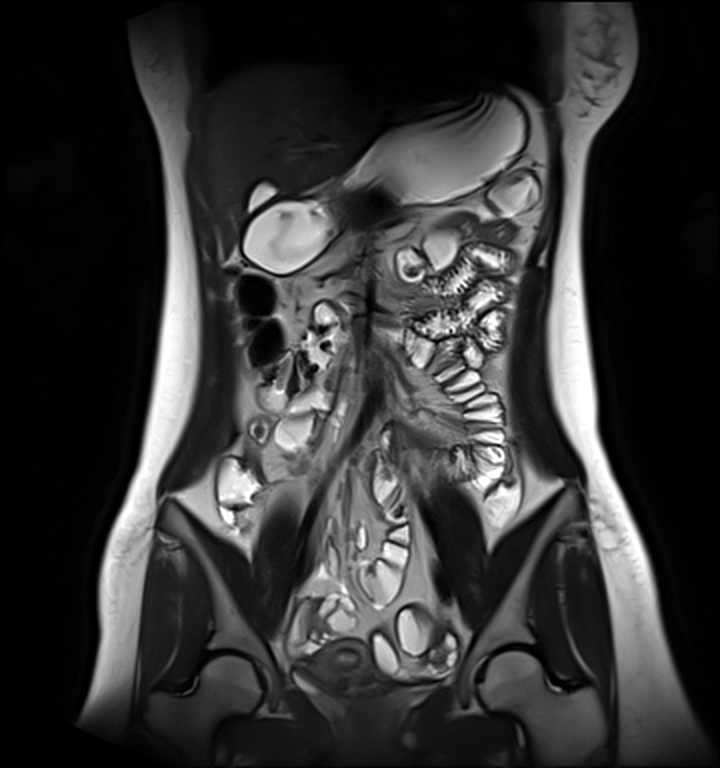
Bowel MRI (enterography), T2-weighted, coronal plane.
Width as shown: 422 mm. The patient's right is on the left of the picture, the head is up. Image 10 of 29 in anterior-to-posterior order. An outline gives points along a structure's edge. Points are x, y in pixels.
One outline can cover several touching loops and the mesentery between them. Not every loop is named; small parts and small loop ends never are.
The slice passes through the stomach on both sides, the jejunum/ileum on both sides, the cecum on the right side, the ascending colon on the right side, the transverse colon on both sides, the descending colon on the left side and the sigmoid colon.
The stomach appears in 2 parts: outline 280,196 325,198 337,228 335,239 317,261 287,277 276,277 250,265 238,249 242,226 250,214; outline 482,90 513,94 525,106 531,122 523,155 499,179 453,205 435,207 404,207 383,185 345,197 332,195 332,184 342,181 378,134 419,116 432,102 469,98.
Jejunum/ileum, 4 separate parts: outline 316,386 335,392 337,403 345,408 339,433 337,437 326,435 311,451 288,455 268,439 270,424 291,412 296,402 309,396; outline 328,544 337,550 337,577 347,586 357,606 357,625 349,637 326,645 315,655 292,657 286,651 286,630 294,606 302,598 319,598 334,589 333,581 316,581 312,577; outline 462,212 469,212 482,224 509,220 519,228 517,237 509,244 519,256 519,267 511,276 515,291 505,324 505,345 483,368 485,381 501,396 505,406 507,463 503,475 478,493 463,483 446,479 434,460 421,451 399,452 395,471 411,510 409,563 403,589 395,601 376,611 358,585 358,568 380,555 388,529 370,495 370,454 380,445 382,428 399,422 429,436 440,446 466,441 462,430 446,419 457,418 458,410 434,383 430,372 412,367 384,335 398,323 398,310 414,293 414,284 430,274 441,274 456,263 466,240 448,220; outline 374,628 387,632 399,654 401,667 395,675 378,671 372,663 368,636.
The cecum occupies outline 222,456 241,458 263,482 253,505 245,510 247,523 233,529 220,519 214,501 214,472.
The ascending colon is seen at outline 252,416 263,416 269,424 267,443 259,448 265,470 263,481 242,457 244,432.
The transverse colon appears in 3 parts: outline 228,266 259,274 277,286 275,315 283,324 285,347 290,350 298,347 314,302 322,298 333,300 347,292 363,304 361,315 343,324 349,341 331,358 325,371 315,374 315,389 305,397 294,397 275,421 258,407 254,382 246,379 238,367 238,322 232,305 232,284 224,273; outline 434,226 455,226 461,232 463,239 457,259 437,273 428,265 423,277 417,281 398,279 392,269 394,254 408,246 419,250 422,236; outline 518,168 531,168 537,172 541,180 539,203 531,211 511,219 480,221 472,213 472,208 480,203 490,186.
The descending colon occupies outline 510,442 515,442 515,449 519,452 525,495 521,499 496,501 490,495 492,486 514,483 508,477 512,469.
The sigmoid colon appears in 2 parts: outline 410,602 423,604 436,618 445,618 449,622 447,629 439,634 423,657 408,657 402,653 394,635 394,616 398,608; outline 510,458 511,469 507,477 513,483 496,483 491,486 489,495 496,502 500,500 521,500 523,498 523,503 513,519 510,519 503,527 496,529 488,525 484,517 482,496 494,482 497,482 504,475.